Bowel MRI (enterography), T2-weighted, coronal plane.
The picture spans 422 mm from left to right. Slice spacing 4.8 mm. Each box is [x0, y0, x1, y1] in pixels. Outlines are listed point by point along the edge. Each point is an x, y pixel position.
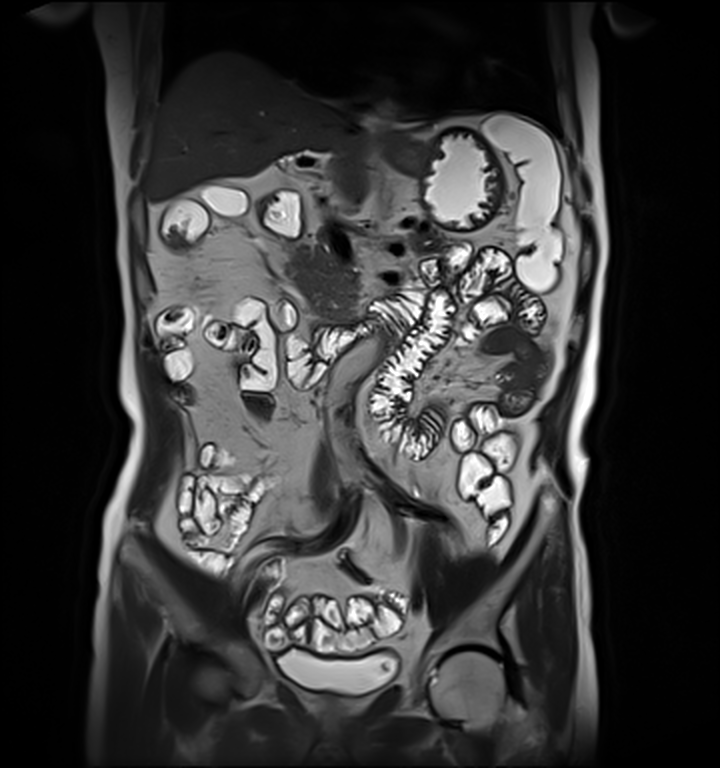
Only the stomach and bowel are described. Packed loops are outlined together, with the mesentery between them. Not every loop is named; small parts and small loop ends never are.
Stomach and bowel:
- Stomach: box [254, 192, 279, 235]; box [418, 126, 507, 231]
- Duodenum: box [276, 188, 305, 241]; outline 414,270 425,288 425,297 415,325 403,337 372,333 371,337 356,341 347,351 342,345 333,365 324,365 314,357 310,347 310,332 314,326 320,322 347,324 367,318 366,302 376,296 393,296 406,280 414,279
- Jejunum/ileum: outline 172,304 187,304 199,310 199,321 187,336 187,347 193,352 193,373 181,382 193,386 197,399 191,407 179,406 191,416 197,449 213,440 218,450 223,448 235,456 235,463 221,470 222,476 279,476 279,483 251,506 245,537 233,548 233,569 225,577 216,577 192,563 188,552 198,550 184,547 178,537 180,414 170,403 174,395 172,380 164,367 162,338 154,333 158,312; outline 248,296 261,298 268,314 285,296 297,306 299,316 291,331 283,335 277,332 275,391 267,392 275,400 275,409 269,421 263,415 250,413 240,397 238,366 252,358 246,359 239,349 214,349 202,335 204,316 219,318 222,326 235,322 234,304; outline 276,556 285,558 281,585 289,588 290,604 302,594 329,594 343,608 348,594 361,594 379,606 386,603 386,592 399,592 407,600 407,617 401,620 399,633 376,637 365,651 318,651 307,641 292,641 285,649 262,645 262,632 272,629 262,625 262,610 270,593 270,578 262,577 262,570; outline 290,334 297,334 311,350 313,361 325,366 309,391 292,389 286,383 286,338; outline 460,242 471,244 470,260 478,246 503,246 511,254 515,281 543,300 545,325 533,337 545,352 545,375 537,399 521,419 502,419 497,431 475,436 473,453 456,453 450,445 452,422 456,418 465,420 466,408 476,400 499,402 506,388 500,385 496,374 502,366 512,363 511,359 480,349 486,332 503,328 512,320 482,327 469,343 458,343 462,328 470,323 468,308 474,302 458,303 453,331 439,355 415,380 413,401 407,404 405,412 409,420 433,404 447,412 449,423 439,445 427,454 429,457 414,461 400,455 398,448 378,433 370,411 370,390 382,364 422,313 428,288 420,281 420,262 424,258 439,258 445,279 451,284 454,270 446,252
- Ascending colon: outline 170,228 185,232 190,242 195,240 187,251 172,251 160,241 160,234 167,234
- Transverse colon: box [156, 196, 211, 241]
- Descending colon: outline 508,424 521,434 517,463 505,472 513,486 513,503 482,521 473,501 462,501 454,495 458,460 462,454 479,450 486,436; outline 492,114 517,114 537,124 555,138 559,148 563,164 559,225 565,236 565,253 559,262 561,283 551,293 528,291 516,279 514,260 522,248 507,231 498,229 516,205 518,178 512,164 478,127 482,118
- Sigmoid colon: outline 342,546 353,550 353,559 373,578 371,585 354,583 336,567 336,550; box [486, 508, 511, 547]